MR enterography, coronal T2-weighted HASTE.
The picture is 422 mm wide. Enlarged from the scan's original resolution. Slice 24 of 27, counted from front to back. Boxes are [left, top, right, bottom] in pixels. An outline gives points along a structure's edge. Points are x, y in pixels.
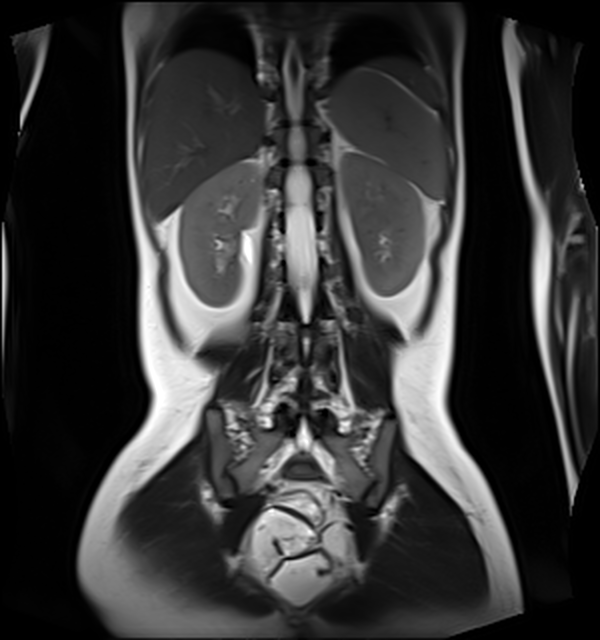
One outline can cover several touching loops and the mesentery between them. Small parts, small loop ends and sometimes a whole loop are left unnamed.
The small bowel is seen at outline 264,508 293,510 311,526 313,535 309,536 301,551 282,553 279,561 262,573 256,571 250,561 248,538 252,524.
The sigmoid colon lies at box [318, 522, 347, 561].
The rectum appears in 2 parts: box [266, 548, 333, 607]; outline 290,490 309,492 323,510 323,521 312,523 303,513 274,503 276,496.